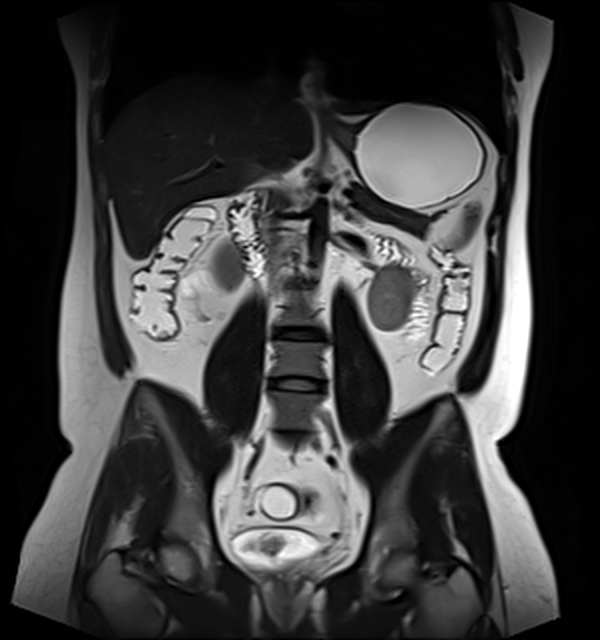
MR enterography, coronal T2-weighted HASTE.
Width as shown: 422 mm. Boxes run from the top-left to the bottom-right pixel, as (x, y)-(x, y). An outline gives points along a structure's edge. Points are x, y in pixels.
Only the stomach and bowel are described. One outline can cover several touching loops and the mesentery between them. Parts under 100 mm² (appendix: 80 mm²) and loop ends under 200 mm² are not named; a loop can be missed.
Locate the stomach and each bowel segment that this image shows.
The stomach is seen at box (352, 100)-(487, 209).
The duodenum is seen at box (226, 186)-(269, 279).
Small intestine, 2 separate parts: outline (200, 268) (207, 270) (207, 279) (195, 286) (193, 297) (184, 297) (176, 287) (180, 278); outline (368, 232) (399, 240) (415, 256) (415, 265) (429, 276) (431, 313) (429, 323) (421, 335) (410, 333) (406, 325) (416, 284) (407, 269) (395, 263) (380, 263) (372, 255) (372, 244) (366, 235).
Ascending colon: outline (170, 226) (199, 236) (203, 243) (179, 272) (175, 286) (175, 313) (181, 324) (179, 335) (173, 341) (152, 341) (128, 317) (132, 299) (130, 276) (148, 263) (160, 236).
The transverse colon is seen at box (172, 202)-(219, 239).
The descending colon occupies outline (434, 242) (445, 244) (462, 262) (467, 262) (473, 270) (473, 279) (471, 307) (461, 347) (445, 371) (430, 377) (418, 365) (418, 356) (430, 343) (436, 300) (442, 287) (442, 272) (428, 257) (428, 248).
The sigmoid colon lies at box (252, 482)-(321, 521).